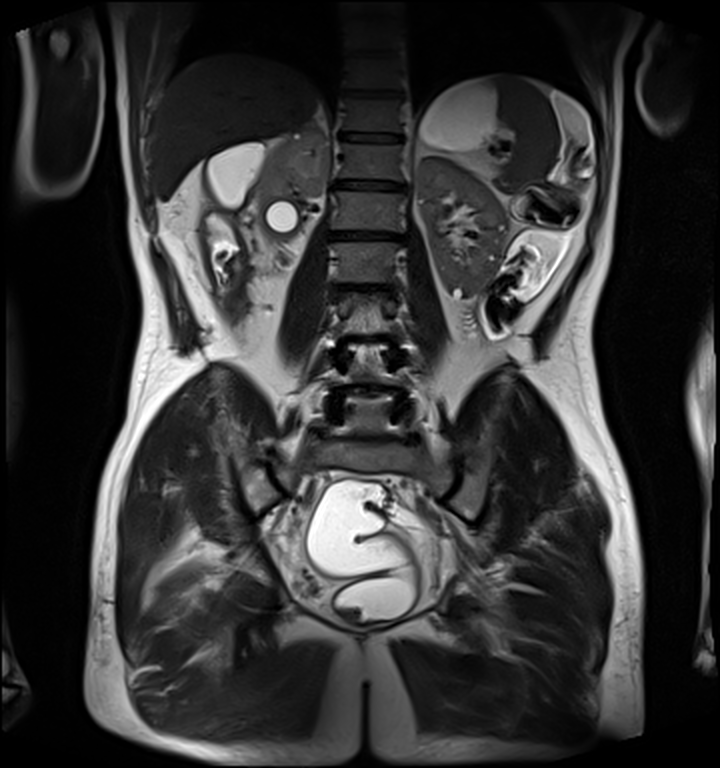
Bowel MRI (enterography), T2-weighted, coronal plane.
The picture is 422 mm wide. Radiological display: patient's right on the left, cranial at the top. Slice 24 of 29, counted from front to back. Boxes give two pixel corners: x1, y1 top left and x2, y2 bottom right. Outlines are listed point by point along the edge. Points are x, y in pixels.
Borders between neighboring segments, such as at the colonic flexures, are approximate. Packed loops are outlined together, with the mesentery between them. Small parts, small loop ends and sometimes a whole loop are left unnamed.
Seen on this image: the stomach on the left side, the ascending colon on the right side, the descending colon on the left side, the sigmoid colon and the rectum.
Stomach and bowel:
- Stomach: box x1=418 y1=78 x2=499 y2=153
- Ascending colon: box x1=198 y1=142 x2=265 y2=325
- Descending colon: outline 554,90 561,90 591,112 597,175 579,194 581,213 571,228 571,247 551,283 525,308 507,339 488,341 480,333 474,306 496,277 510,238 524,227 510,215 510,200 532,186 549,182 548,172 556,165 562,149 558,114 548,105 548,96
- Sigmoid colon: outline 340,478 379,480 393,488 415,516 419,531 408,535 403,527 386,521 381,511 351,497 324,499 316,505 324,488
- Rectum: box x1=304 y1=498 x2=419 y2=627